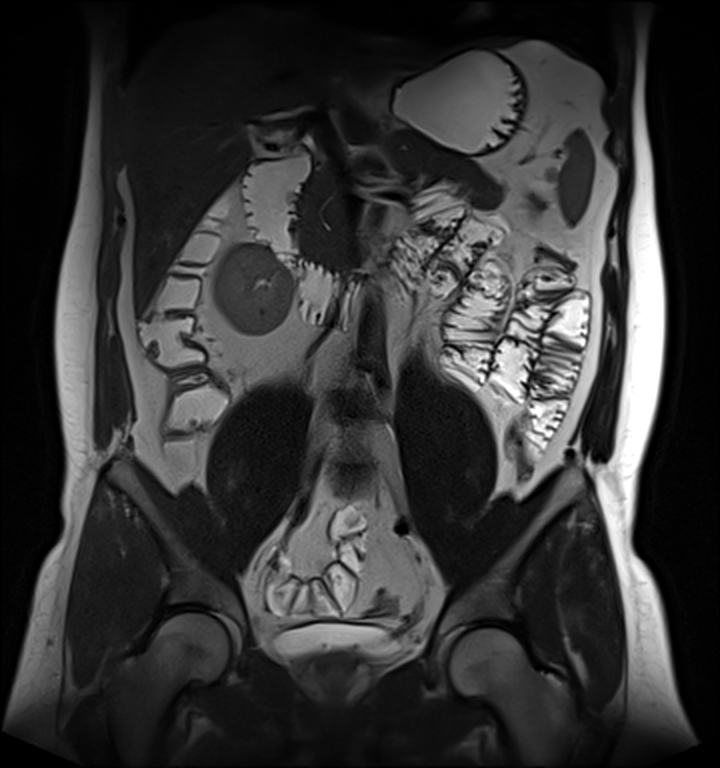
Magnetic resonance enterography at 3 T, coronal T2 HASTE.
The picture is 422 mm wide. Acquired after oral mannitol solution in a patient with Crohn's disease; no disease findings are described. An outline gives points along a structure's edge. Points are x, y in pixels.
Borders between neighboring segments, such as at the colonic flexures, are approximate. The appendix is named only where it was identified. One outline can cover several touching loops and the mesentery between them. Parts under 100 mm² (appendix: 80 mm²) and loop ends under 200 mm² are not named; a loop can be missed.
The slice passes through the stomach on the patient's left, the duodenum on both sides of the midline, the small bowel on both sides of the midline, the ascending colon on the patient's right, the descending colon on the patient's left and the sigmoid colon.
The stomach lies at outline (468, 48) (489, 48) (509, 58) (521, 70) (529, 94) (527, 111) (517, 133) (499, 151) (483, 157) (466, 157) (442, 149) (396, 121) (388, 109) (390, 90) (396, 82).
The duodenum lies in 2 separate regions: outline (298, 146) (307, 148) (313, 156) (313, 173) (299, 198) (301, 251) (326, 266) (357, 272) (365, 278) (365, 291) (349, 331) (340, 331) (331, 319) (308, 323) (300, 317) (292, 274) (265, 247) (250, 239) (244, 225) (238, 199) (238, 178) (244, 168) (252, 160) (285, 156); outline (438, 182) (449, 182) (459, 190) (467, 213) (427, 268) (417, 289) (394, 295) (382, 285) (390, 273) (388, 252) (392, 240) (412, 225) (414, 198).
Small bowel, 2 separate parts: outline (346, 504) (355, 504) (367, 516) (367, 551) (351, 609) (339, 619) (309, 623) (294, 623) (268, 613) (264, 607) (264, 576) (272, 554) (285, 550) (293, 571) (302, 578) (319, 574) (334, 557) (326, 524); outline (456, 186) (476, 208) (505, 220) (509, 229) (497, 253) (514, 284) (534, 268) (555, 266) (591, 296) (589, 341) (581, 373) (563, 423) (543, 451) (534, 451) (528, 445) (523, 407) (498, 399) (489, 389) (470, 391) (438, 365) (442, 349) (440, 320) (448, 302) (436, 299) (424, 278) (468, 213).
Ascending colon: outline (218, 198) (227, 200) (229, 215) (221, 228) (221, 245) (203, 276) (193, 339) (205, 348) (207, 367) (214, 378) (225, 384) (229, 403) (215, 423) (199, 435) (170, 441) (158, 433) (158, 424) (170, 401) (168, 376) (146, 359) (136, 337) (136, 318) (150, 305) (170, 264) (206, 208).
Descending colon: outline (516, 420) (521, 422) (523, 447) (531, 462) (521, 467) (516, 467) (516, 458) (506, 447) (506, 430).
The sigmoid colon occupies outline (378, 588) (385, 588) (392, 596) (397, 598) (399, 602) (397, 615) (395, 617) (360, 619) (360, 614) (370, 607) (372, 598).